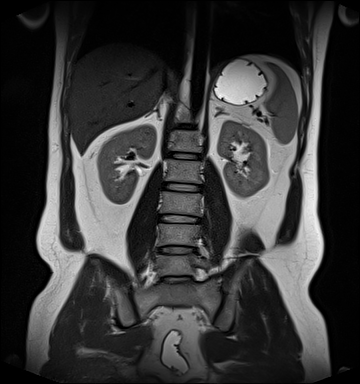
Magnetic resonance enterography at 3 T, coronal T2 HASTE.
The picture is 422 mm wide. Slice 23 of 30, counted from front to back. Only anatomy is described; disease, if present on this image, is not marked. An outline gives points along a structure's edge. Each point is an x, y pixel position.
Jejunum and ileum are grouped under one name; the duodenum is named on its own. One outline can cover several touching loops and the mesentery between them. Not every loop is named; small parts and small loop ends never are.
The slice passes through the stomach on the patient's left, the sigmoid colon and the rectum.
{"stomach": "outline 237,57 245,58 256,64 265,74 268,81 267,89 261,96 253,102 242,105 224,102 218,99 212,90 215,79 222,67", "sigmoid colon": "outline 171,329 176,329 181,332 182,336 180,341 166,336", "rectum": "outline 165,337 180,342 179,351 189,365 189,368 185,373 178,374 161,363 161,346"}